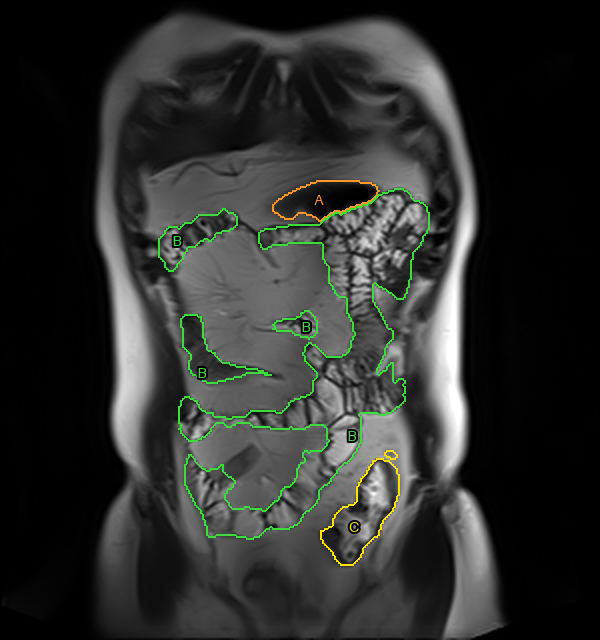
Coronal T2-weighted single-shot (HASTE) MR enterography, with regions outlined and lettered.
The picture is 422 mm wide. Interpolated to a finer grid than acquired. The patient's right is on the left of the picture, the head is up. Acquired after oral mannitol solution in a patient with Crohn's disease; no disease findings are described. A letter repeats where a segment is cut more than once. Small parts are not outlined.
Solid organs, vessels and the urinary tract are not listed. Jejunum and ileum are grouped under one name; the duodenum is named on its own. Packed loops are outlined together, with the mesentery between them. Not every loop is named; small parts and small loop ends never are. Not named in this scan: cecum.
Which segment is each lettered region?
A: transverse colon
B: small bowel
C: sigmoid colon